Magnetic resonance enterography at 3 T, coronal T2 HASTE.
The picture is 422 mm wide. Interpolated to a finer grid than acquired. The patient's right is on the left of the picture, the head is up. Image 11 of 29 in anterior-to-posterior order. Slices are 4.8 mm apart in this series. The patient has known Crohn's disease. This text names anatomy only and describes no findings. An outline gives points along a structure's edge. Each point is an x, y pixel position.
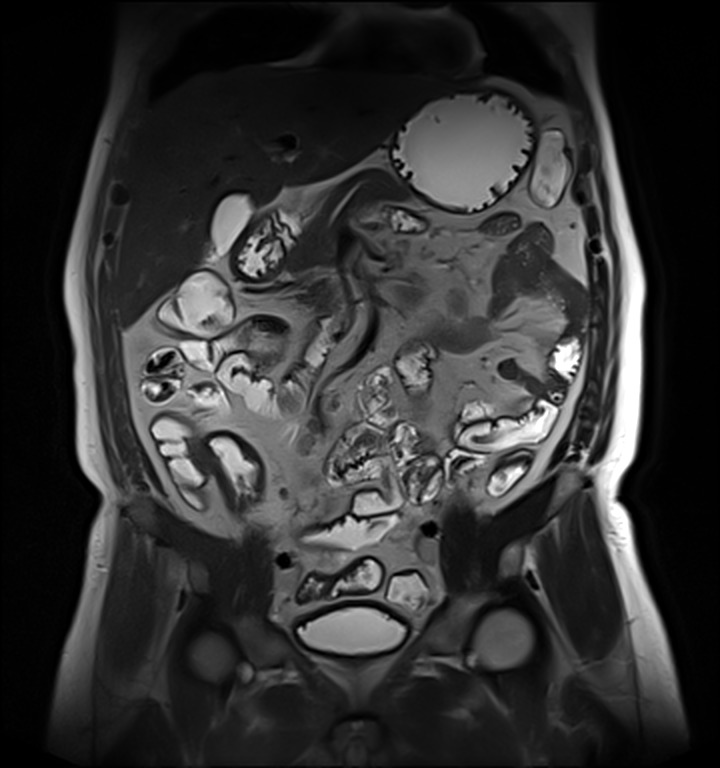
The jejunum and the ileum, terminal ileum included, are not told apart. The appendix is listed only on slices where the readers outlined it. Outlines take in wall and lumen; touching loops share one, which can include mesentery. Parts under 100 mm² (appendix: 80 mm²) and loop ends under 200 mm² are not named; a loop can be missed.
The stomach appears in 2 parts: outline 278,206 295,210 301,218 301,231 285,269 273,281 238,279 230,267 234,244 268,208; outline 470,86 491,86 517,96 535,120 535,151 517,183 497,205 469,215 456,215 428,207 402,183 392,169 388,144 418,106 442,92.
The duodenum occupies outline 412,272 429,282 429,293 415,307 406,309 396,299 396,286 401,284 421,290 410,277.
Jejunum/ileum, 4 separate parts: outline 264,312 275,312 295,326 295,339 285,350 287,359 276,363 265,376 276,386 300,357 312,322 326,314 333,316 327,359 315,382 311,405 297,417 266,419 252,415 241,395 226,391 233,413 208,413 194,407 184,386 196,378 212,378 209,371 198,371 180,357 180,340 207,340 234,322; outline 214,430 231,430 251,440 263,454 263,495 241,519 232,519 216,484 200,475 186,453 186,438 190,434 199,438; outline 502,206 519,208 526,222 532,218 549,222 549,231 557,242 557,261 575,272 585,290 583,363 573,387 567,390 561,415 549,435 535,447 492,451 481,465 470,467 459,476 455,489 442,483 435,501 425,507 406,509 397,535 379,545 355,551 300,545 300,532 306,526 337,518 348,509 350,498 360,486 386,491 383,483 373,479 345,489 326,487 322,470 328,444 344,424 360,417 360,378 387,366 396,346 405,346 436,318 463,322 488,313 494,264 510,236 482,233 476,224, not counting the area inside outline 544,294 551,294 557,302 559,329 543,356 543,379 519,357 504,357 495,364 500,378 517,384 533,399 519,415 496,413 494,404 485,399 460,403 457,415 443,422 445,435 438,447 436,438 420,431 420,424 398,405 394,380 410,398 431,392 442,350 465,352 489,342 498,335 494,322 502,317 512,298; outline 384,204 395,204 425,214 429,218 429,231 417,237 384,231 378,225 378,210.
The cecum occupies outline 180,440 185,442 189,461 209,482 205,486 209,511 192,511 182,501 154,453 154,442 165,444.
The ascending colon lies in 2 separate regions: outline 160,346 179,348 185,375 181,387 171,399 165,405 154,407 140,395 138,384 144,356; outline 158,412 185,414 195,422 195,429 185,441 152,443 148,437 148,418.
The transverse colon appears in 2 parts: outline 204,266 215,268 227,282 235,306 233,321 207,339 176,339 156,331 154,318 160,302 184,274; outline 550,126 567,130 571,148 571,181 567,184 563,201 548,211 528,195 528,178 532,164 536,165 538,140 544,128.
Sigmoid colon, 2 separate parts: outline 362,554 375,554 383,562 386,580 408,566 419,568 431,586 427,609 420,615 386,601 385,579 381,589 371,595 342,595 339,599 316,599 305,605 292,603 292,588 308,568 314,572 337,572; outline 516,448 537,452 531,471 507,495 486,495 486,476 492,464 500,454.